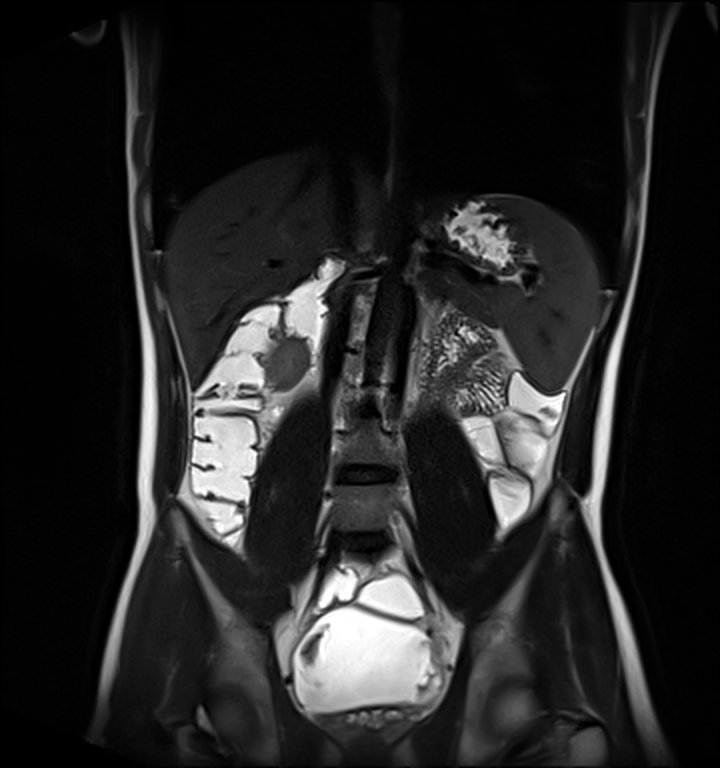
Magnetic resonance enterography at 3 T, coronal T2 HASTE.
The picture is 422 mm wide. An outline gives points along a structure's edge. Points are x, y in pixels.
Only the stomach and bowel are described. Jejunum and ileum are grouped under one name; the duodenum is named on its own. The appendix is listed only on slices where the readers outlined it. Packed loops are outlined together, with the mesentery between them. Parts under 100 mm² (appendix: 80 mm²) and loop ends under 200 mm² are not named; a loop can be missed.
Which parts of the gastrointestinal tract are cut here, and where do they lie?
The stomach is seen at outline (468, 196) (487, 196) (505, 212) (513, 235) (523, 248) (517, 267) (509, 273) (496, 273) (474, 263) (444, 241) (438, 216) (450, 204).
The duodenum is seen at outline (328, 254) (345, 258) (347, 271) (325, 294) (329, 317) (321, 347) (314, 355) (301, 339) (282, 333) (280, 300).
The small intestine appears in 2 parts: outline (338, 564) (351, 566) (359, 574) (359, 585) (349, 603) (314, 613) (312, 604) (318, 582); outline (440, 310) (469, 318) (497, 336) (511, 373) (505, 386) (507, 405) (495, 417) (480, 409) (473, 417) (464, 413) (458, 419) (454, 410) (431, 391) (425, 397) (420, 395) (418, 352) (430, 322).
The cecum is seen at outline (240, 504) (245, 506) (243, 537) (237, 547) (230, 547) (212, 531) (208, 518) (229, 516).
Ascending colon: outline (268, 300) (279, 302) (281, 317) (275, 345) (263, 360) (265, 407) (257, 416) (261, 449) (251, 495) (247, 505) (240, 503) (229, 515) (206, 517) (188, 485) (192, 388) (222, 349) (238, 318).
The descending colon appears in 2 parts: outline (486, 468) (502, 476) (519, 470) (535, 484) (531, 511) (509, 529) (498, 529) (492, 521) (492, 504) (484, 487); outline (512, 372) (521, 372) (538, 392) (546, 396) (560, 392) (567, 394) (565, 409) (551, 445) (537, 421) (528, 419) (517, 407) (508, 407) (506, 386).
The sigmoid colon appears in 2 parts: outline (386, 570) (401, 570) (407, 574) (427, 598) (427, 615) (421, 621) (404, 623) (386, 619) (352, 603) (356, 588) (364, 580); outline (510, 408) (521, 410) (528, 420) (537, 422) (547, 436) (547, 457) (535, 483) (519, 469) (512, 473) (480, 459) (458, 423) (460, 416) (473, 418) (480, 410) (497, 420) (498, 412).